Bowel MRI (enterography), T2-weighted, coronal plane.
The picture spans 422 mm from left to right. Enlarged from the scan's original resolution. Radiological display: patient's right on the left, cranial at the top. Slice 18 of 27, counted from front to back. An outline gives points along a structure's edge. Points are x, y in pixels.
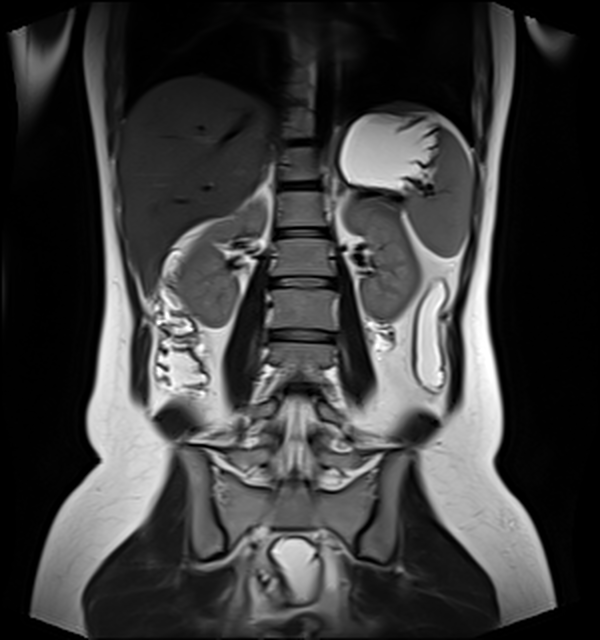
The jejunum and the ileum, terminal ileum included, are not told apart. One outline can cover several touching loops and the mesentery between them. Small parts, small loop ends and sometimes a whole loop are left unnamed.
The slice passes through the stomach to the left of the midline, the small intestine on both sides of the midline, the ascending colon to the right of the midline, the transverse colon to the right of the midline, the descending colon to the left of the midline, the sigmoid colon and the rectum.
The stomach lies at outline (364, 112) (393, 112) (427, 118) (437, 124) (439, 153) (433, 162) (431, 177) (425, 183) (418, 183) (407, 191) (366, 189) (344, 183) (336, 169) (336, 150) (348, 122).
Small intestine, 2 separate parts: outline (258, 568) (275, 572) (273, 591) (265, 599) (250, 599) (250, 580) (252, 576) (258, 575); outline (370, 324) (389, 324) (393, 328) (395, 345) (389, 351) (380, 353) (370, 347).
Ascending colon: outline (168, 286) (173, 299) (181, 304) (183, 313) (195, 322) (197, 331) (205, 338) (203, 363) (211, 379) (205, 380) (207, 393) (201, 399) (170, 397) (158, 389) (154, 381) (154, 356) (160, 335) (156, 327) (156, 306).
The transverse colon occupies outline (174, 250) (181, 254) (181, 259) (167, 275) (162, 277) (162, 264).
The descending colon occupies outline (440, 278) (449, 288) (439, 322) (445, 383) (439, 393) (432, 395) (416, 383) (412, 373) (412, 322) (426, 288).
The sigmoid colon occupies outline (278, 536) (309, 538) (317, 544) (319, 557) (295, 573) (282, 573) (274, 569) (266, 557) (266, 548).
The rectum lies in 2 separate regions: outline (318, 558) (323, 560) (323, 573) (317, 599) (301, 607) (272, 607) (270, 600) (276, 580) (284, 574) (301, 572); outline (298, 614) (317, 616) (323, 622) (323, 627) (311, 639) (292, 639) (286, 633) (286, 624).